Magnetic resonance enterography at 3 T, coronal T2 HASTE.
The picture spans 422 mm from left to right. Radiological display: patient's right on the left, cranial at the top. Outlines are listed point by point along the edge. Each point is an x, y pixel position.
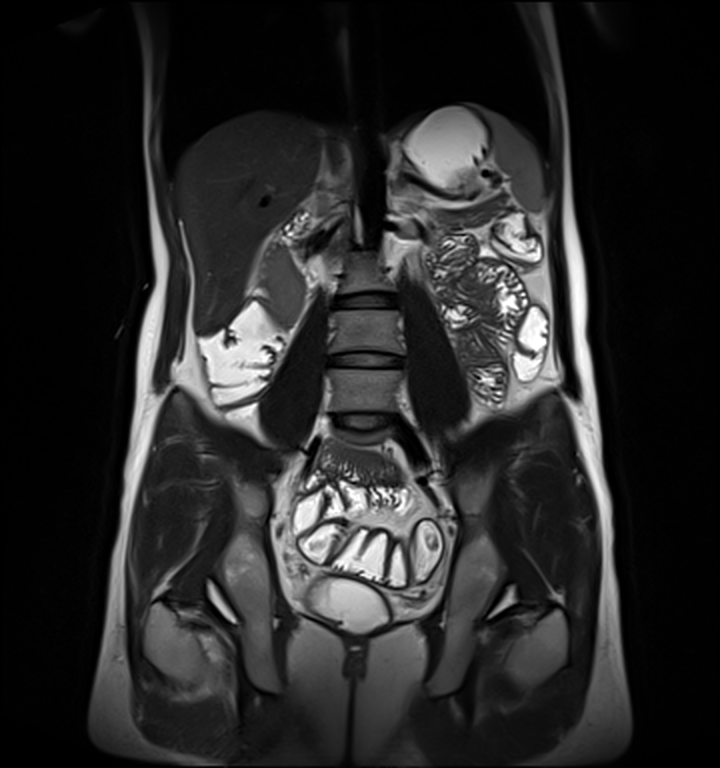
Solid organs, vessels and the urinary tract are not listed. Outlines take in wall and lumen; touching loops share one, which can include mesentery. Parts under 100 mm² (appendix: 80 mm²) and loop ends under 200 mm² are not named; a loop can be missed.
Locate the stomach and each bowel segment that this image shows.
The stomach is seen at outline 442,104 473,108 491,130 487,157 457,197 428,187 406,161 400,147 408,128.
Duodenum: outline 300,208 309,208 319,218 317,227 309,232 299,247 268,247 270,236.
The small intestine appears in 2 parts: outline 330,438 337,438 344,448 381,450 386,460 393,458 401,470 403,485 413,498 409,511 396,513 389,507 368,507 359,517 326,517 303,531 292,531 290,518 296,484 318,467 318,450; outline 452,228 471,232 484,254 511,264 529,294 529,305 507,354 507,395 503,405 495,409 480,403 470,391 446,337 422,265 424,246 440,230.
Ascending colon: outline 248,296 261,300 285,334 285,347 273,364 271,379 259,394 253,413 243,419 226,419 208,395 196,353 196,338 225,326.
The descending colon appears in 2 parts: outline 512,208 527,214 531,227 541,238 543,257 537,265 518,267 492,239 492,224; outline 532,302 541,304 549,314 549,347 539,375 524,383 514,377 510,356 516,347 516,330.
Sigmoid colon: outline 326,518 345,518 352,528 387,528 404,544 420,518 433,518 445,538 443,557 433,575 419,585 388,589 377,583 364,583 329,567 312,565 298,553 294,532 303,532.
The rectum lies at outline 322,578 349,580 350,584 363,584 362,588 373,588 369,591 379,592 389,602 387,611 393,612 389,621 352,633 340,627 344,625 341,621 306,609 310,588.